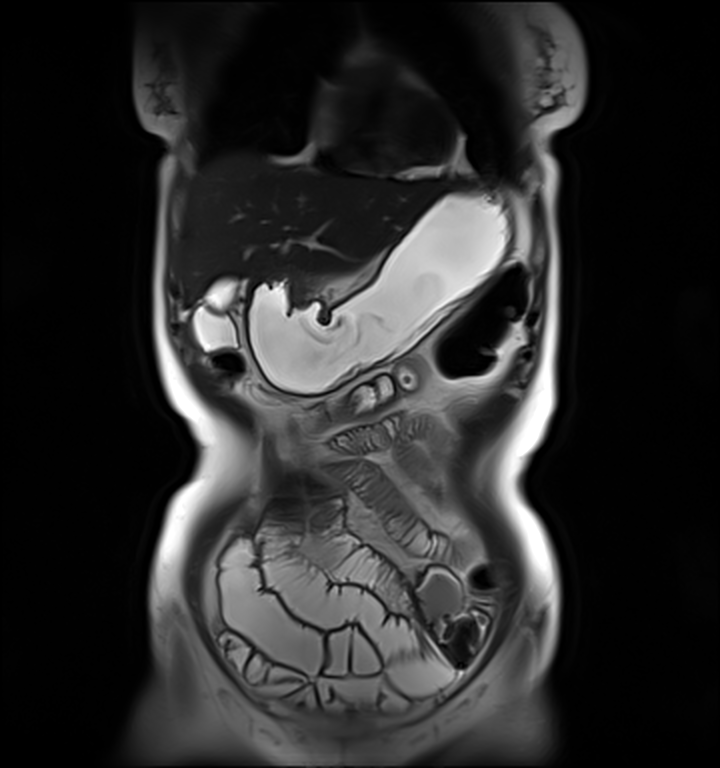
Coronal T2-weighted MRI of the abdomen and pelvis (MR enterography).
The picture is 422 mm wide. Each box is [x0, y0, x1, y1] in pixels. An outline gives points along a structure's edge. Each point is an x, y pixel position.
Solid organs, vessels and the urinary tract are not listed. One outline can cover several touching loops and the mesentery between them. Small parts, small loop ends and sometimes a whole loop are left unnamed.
{"stomach": "outline 478,184 497,186 507,194 515,210 513,253 421,345 321,397 290,397 262,377 242,333 250,280 291,270 301,276 306,300 319,296 333,304 364,283 432,200", "small intestine": "outline 340,492 349,506 345,527 403,570 423,631 427,630 453,665 463,670 463,675 451,685 422,697 415,707 405,711 392,713 374,707 353,715 332,715 294,703 283,693 256,689 220,649 218,640 226,627 216,583 220,554 238,536 253,536 266,508 274,502 284,498 313,502, minus the area inside outline 308,532 315,532 324,546 343,546 343,557 333,569 316,569 306,559 300,544 306,541; outline 396,410 403,410 408,416 435,416 445,424 449,437 439,447 428,445 421,437 409,442 427,452 433,464 433,475 418,483 396,463 391,447 377,455 361,457 373,458 403,494 409,507 430,528 453,542 455,563 447,567 406,555 378,521 374,510 350,495 320,461 355,458 355,455 330,449 326,442 342,430 362,424 379,424", "transverse colon": "box [188, 304, 245, 381]; outline 400,362 419,370 417,389 413,393 404,393 400,389 397,399 383,411 352,417 350,408 342,405 342,396 354,384 367,382; outline 514,260 527,270 529,303 503,340 497,371 477,379 442,381 430,367 436,334 466,307 482,284 506,262", "descending colon": "box [468, 566, 497, 589]", "sigmoid colon": "outline 430,562 455,570 466,590 499,592 497,621 467,667 456,667 422,627 414,590 420,572"}